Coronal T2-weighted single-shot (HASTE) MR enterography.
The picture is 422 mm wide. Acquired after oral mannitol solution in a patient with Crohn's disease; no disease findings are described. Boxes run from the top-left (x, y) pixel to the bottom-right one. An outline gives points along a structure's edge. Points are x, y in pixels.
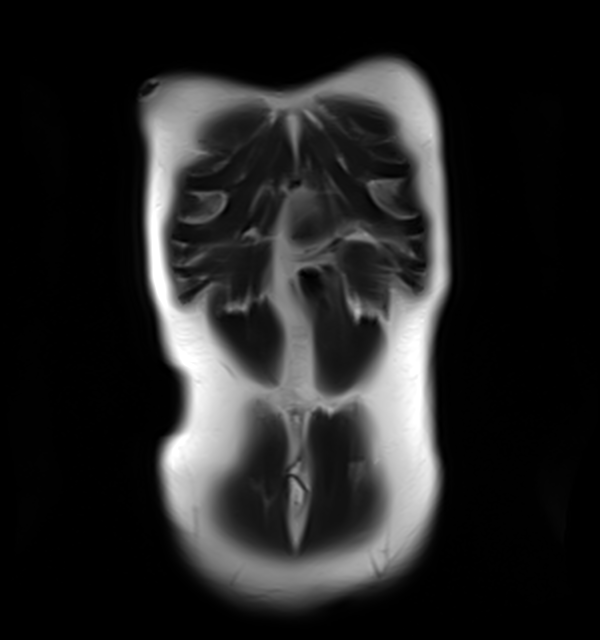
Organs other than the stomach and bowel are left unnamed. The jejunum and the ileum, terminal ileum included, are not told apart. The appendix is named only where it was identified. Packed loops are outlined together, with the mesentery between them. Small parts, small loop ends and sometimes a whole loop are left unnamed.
This slice shows the stomach, the small intestine and the transverse colon.
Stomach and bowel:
- Stomach: box (292, 222) to (323, 243)
- Small intestine: box (288, 474) to (305, 503)
- Transverse colon: box (296, 268) to (325, 303)